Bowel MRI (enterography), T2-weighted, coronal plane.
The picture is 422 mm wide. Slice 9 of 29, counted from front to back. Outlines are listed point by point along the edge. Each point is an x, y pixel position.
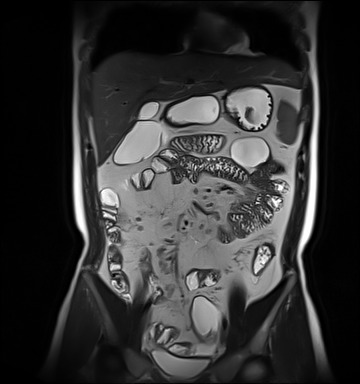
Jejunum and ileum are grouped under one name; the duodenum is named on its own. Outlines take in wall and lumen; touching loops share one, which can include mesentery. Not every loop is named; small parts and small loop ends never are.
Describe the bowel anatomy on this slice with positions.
The slice passes through the stomach, the jejunum/ileum on both sides of the midline, the ascending colon to the right of the midline, the transverse colon on both sides of the midline, the descending colon to the left of the midline and the sigmoid colon.
The stomach occupies outline 247,85 261,85 265,87 273,99 269,123 260,131 245,131 222,116 210,124 192,124 178,128 167,125 161,118 165,106 169,103 190,96 210,94 214,95 222,104 222,98 228,91.
The jejunum/ileum lies in 5 separate regions: outline 106,187 117,193 120,200 116,224 120,228 121,241 117,246 122,255 122,270 129,281 131,302 123,299 110,283 107,266 107,249 110,240 106,234 105,225 101,217 99,201 99,192; outline 191,134 221,134 226,139 219,151 205,154 193,152 197,157 227,157 248,171 252,171 259,164 266,162 270,155 283,165 285,172 271,177 284,180 288,184 288,190 282,195 282,205 273,213 270,223 243,238 236,237 228,243 221,242 217,237 218,227 223,226 227,230 231,229 227,220 227,214 231,210 233,204 241,200 244,188 238,183 212,176 206,172 201,172 195,183 185,178 181,182 173,184 170,173 167,171 157,173 148,189 137,190 129,181 128,189 124,188 122,185 125,182 124,180 126,179 128,182 134,173 139,173 148,168 153,157 166,148 173,137; outline 146,247 149,249 150,266 157,278 157,284 163,292 161,299 156,303 153,303 149,299 150,294 148,283 143,279 139,268 140,252 142,248; outline 154,322 161,322 166,326 176,327 180,331 177,341 187,341 192,344 203,344 209,348 208,352 204,354 185,356 179,356 168,352 164,348 156,344 149,336 149,328; outline 194,268 217,269 220,272 220,278 212,286 189,290 185,284 185,276.
Ascending colon: outline 120,142 139,153 142,160 133,165 116,165 112,163 110,161 111,155.
The transverse colon lies in 2 separate regions: outline 139,120 154,121 162,126 162,139 159,148 150,157 144,159 139,152 121,141; outline 246,136 263,138 270,148 271,155 263,163 259,163 248,170 223,154 235,139.
The descending colon occupies outline 263,241 271,241 274,244 274,256 260,275 258,282 253,284 251,281 251,263 255,248.
The sigmoid colon occupies outline 196,295 203,295 208,298 222,313 223,317 220,328 213,342 200,340 191,327 189,309 192,299.